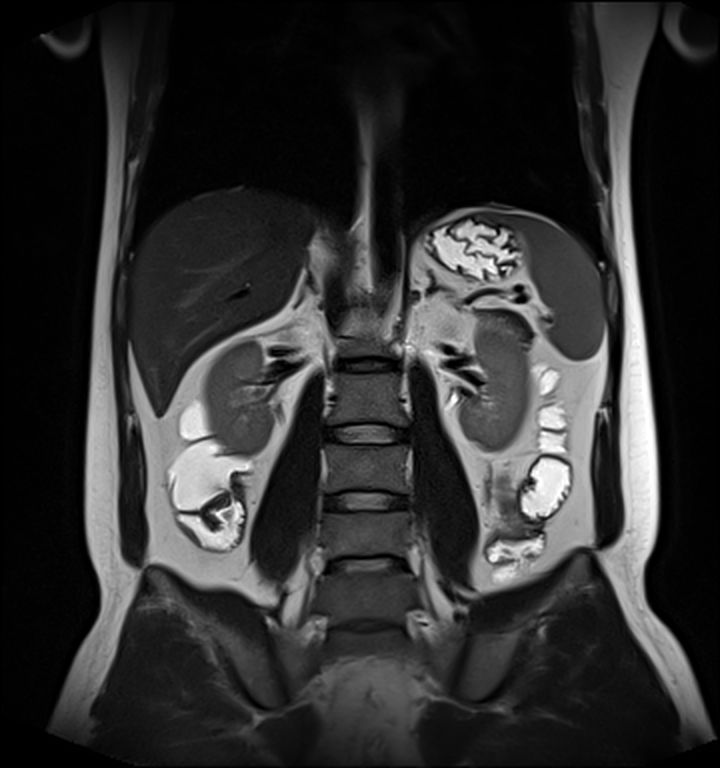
Bowel MRI (enterography), T2-weighted, coronal plane.
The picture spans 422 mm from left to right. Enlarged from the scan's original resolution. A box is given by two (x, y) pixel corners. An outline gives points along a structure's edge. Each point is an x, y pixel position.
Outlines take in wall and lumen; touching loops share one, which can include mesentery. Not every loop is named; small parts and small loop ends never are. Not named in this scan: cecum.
Seen on this image: the stomach on the patient's left, the small intestine on both sides of the midline, the ascending colon on the patient's right and the descending colon on the patient's left.
{"stomach": "box (424, 216)-(523, 283)", "small intestine": "box (174, 496)-(249, 553); box (492, 474)-(517, 527)", "ascending colon": "outline (192, 398) (199, 398) (207, 406) (213, 433) (230, 452) (253, 458) (253, 471) (241, 478) (245, 495) (212, 495) (195, 511) (174, 515) (168, 509) (172, 506) (166, 489) (166, 468) (182, 445) (176, 433) (178, 412)", "descending colon": "outline (538, 362) (553, 366) (561, 376) (557, 393) (569, 422) (567, 459) (573, 481) (567, 499) (543, 524) (543, 553) (515, 579) (498, 583) (492, 579) (494, 566) (484, 557) (484, 544) (494, 530) (505, 530) (518, 521) (516, 492) (538, 455) (536, 414) (544, 400) (530, 373)"}